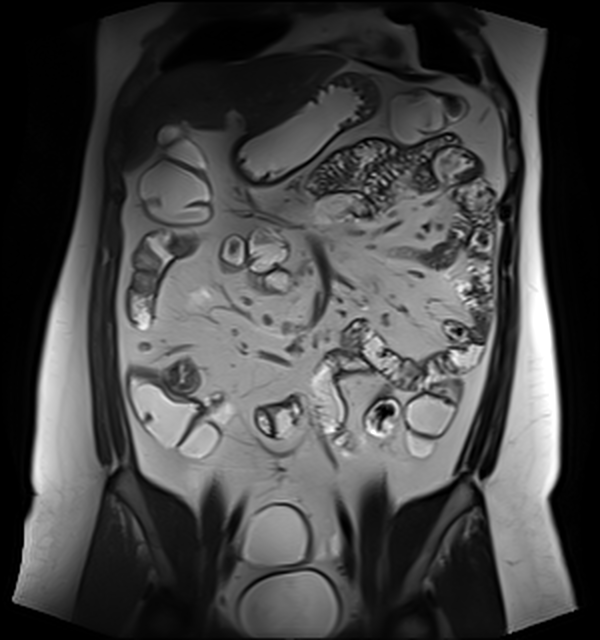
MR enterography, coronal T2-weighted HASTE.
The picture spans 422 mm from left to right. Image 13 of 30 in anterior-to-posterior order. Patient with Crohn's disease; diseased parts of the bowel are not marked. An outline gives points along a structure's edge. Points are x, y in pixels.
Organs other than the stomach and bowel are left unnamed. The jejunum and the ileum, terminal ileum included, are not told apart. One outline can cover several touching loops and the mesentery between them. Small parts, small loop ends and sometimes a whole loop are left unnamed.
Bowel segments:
- Stomach: outline 348,70 369,74 379,86 381,105 373,117 340,133 309,165 277,185 254,187 236,177 228,159 230,146 236,138 289,116 322,82
- Small bowel: outline 152,230 195,236 197,249 169,266 155,300 155,319 147,331 138,331 126,317 124,302 134,271 132,252 142,236; outline 180,358 189,358 201,376 201,383 191,397 176,397 156,381 154,372 167,368; outline 258,226 275,228 289,244 289,257 283,262 283,267 291,272 293,287 287,293 262,293 252,287 247,269 226,271 220,265 218,250 222,240 230,234 247,236; outline 290,394 301,396 303,415 287,437 266,437 254,425 254,408 279,402; outline 440,132 457,134 461,143 481,158 483,175 495,190 495,305 485,353 471,371 436,381 423,391 402,391 392,387 391,393 401,404 401,413 393,433 385,439 370,437 364,431 362,414 388,385 388,380 379,373 352,373 342,377 339,389 347,402 345,427 357,440 357,447 349,455 340,455 324,443 310,421 308,384 316,364 328,350 340,347 340,334 354,318 365,318 385,340 387,347 400,356 423,360 434,352 445,350 450,342 442,331 442,322 446,318 468,319 468,312 454,289 456,282 468,275 468,258 465,251 460,251 447,269 436,271 415,259 402,259 390,253 398,246 429,250 446,239 458,208 443,189 418,193 405,177 400,177 391,186 391,207 373,219 338,219 334,217 338,204 331,197 316,201 304,189 304,180 330,152 362,138 379,136 413,144
- Cecum: outline 150,382 163,386 174,398 195,398 201,402 201,415 183,438 179,451 160,447 134,417 128,396 138,386
- Ascending colon: outline 132,366 145,368 155,377 153,378 153,381 150,381 149,383 138,385 135,389 132,389 128,395 128,392 126,391 126,372 128,371 128,368 131,368
- Transverse colon: outline 182,138 191,138 205,154 205,173 213,192 213,217 195,227 172,227 150,219 144,213 136,191 140,174 170,144; outline 412,88 459,94 467,100 469,109 459,121 450,123 441,131 424,135 413,143 402,143 392,133 390,100 398,92
- Descending colon: outline 446,378 459,378 463,382 457,413 445,433 433,440 433,451 425,457 416,457 408,451 410,430 404,423 404,406 412,396
- Sigmoid colon: outline 224,398 231,398 237,413 227,424 225,437 219,444 217,453 205,461 182,457 180,448 184,438 196,429 208,408; outline 274,502 297,506 309,520 313,530 313,557 307,563 291,567 254,567 242,559 240,542 248,518 258,508